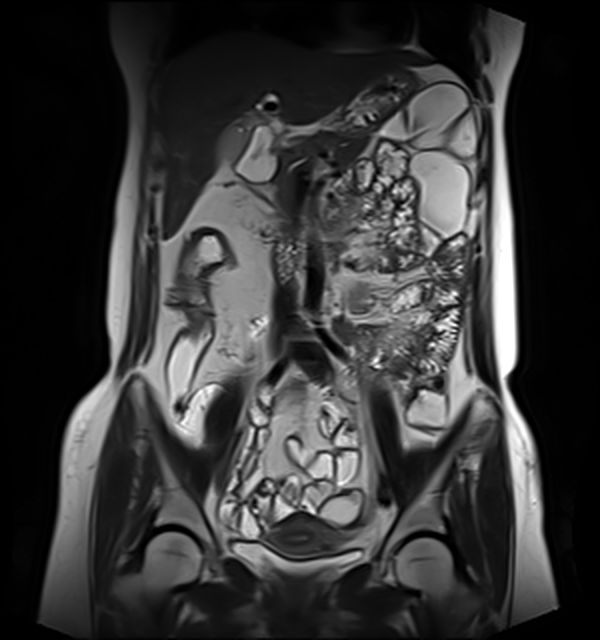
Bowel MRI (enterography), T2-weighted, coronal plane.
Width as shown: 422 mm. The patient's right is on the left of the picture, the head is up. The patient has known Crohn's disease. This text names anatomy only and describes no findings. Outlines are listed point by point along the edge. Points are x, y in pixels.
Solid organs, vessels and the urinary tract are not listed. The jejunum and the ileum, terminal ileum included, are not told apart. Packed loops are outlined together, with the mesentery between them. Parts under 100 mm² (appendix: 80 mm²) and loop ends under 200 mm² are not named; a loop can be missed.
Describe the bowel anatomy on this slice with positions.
The stomach lies at outline 396,70 411,70 419,78 419,91 379,129 334,131 328,125 328,118 345,106 354,94 365,90 380,76.
The duodenum lies in 3 separate regions: outline 256,124 271,126 275,134 273,147 279,158 277,175 265,185 246,183 232,171 234,160 244,149; outline 290,236 303,240 305,249 291,279 287,283 280,283 272,273 270,248 272,240; outline 328,192 335,192 343,202 343,239 339,243 326,239 320,229 320,224 324,221 322,208 326,205 324,196.
The small intestine lies in 3 separate regions: outline 192,312 209,316 217,335 205,348 191,387 173,404 173,409 181,412 192,392 208,382 217,382 221,389 205,408 203,431 197,437 184,437 166,415 164,366 170,342 180,328 188,325 188,316; outline 260,392 269,392 273,396 269,422 271,433 257,460 259,469 266,476 277,480 288,474 297,474 304,484 310,481 286,457 284,440 290,434 297,434 310,450 333,450 330,440 318,431 318,418 324,402 335,404 355,426 359,434 361,465 349,483 338,487 319,504 317,515 296,511 272,525 261,537 246,539 218,519 216,506 244,441 248,408; outline 380,138 393,140 409,152 407,173 417,186 415,215 421,253 431,256 442,242 460,232 467,234 469,250 463,288 463,319 455,353 445,371 426,375 411,391 400,391 387,375 370,369 360,359 352,339 354,326 383,324 394,317 382,303 386,292 426,277 423,267 399,273 378,271 376,262 386,232 354,217 334,189 334,182 340,174 356,160 369,158.
The cecum lies at outline 168,286 180,290 187,288 194,296 213,304 213,317 197,311 192,311 189,315 168,313 162,305 162,294.
The ascending colon is seen at outline 202,226 217,228 223,234 225,244 225,261 211,272 207,280 211,299 194,295 187,287 180,289 170,281 186,245 184,238 194,228.
The transverse colon occupies outline 436,82 455,82 469,98 469,111 447,132 445,145 469,168 471,187 469,215 463,231 442,241 431,255 424,255 416,215 418,186 408,173 410,154 414,150 405,143 382,137 380,126 412,96.
The descending colon occupies outline 470,110 477,114 477,143 475,153 462,159 448,149 446,138 454,124.
Sigmoid colon, 2 separate parts: outline 344,488 361,488 365,492 363,525 355,529 336,529 318,517 320,504; outline 442,372 449,376 449,413 443,429 431,433 412,429 404,421 404,398 420,380.